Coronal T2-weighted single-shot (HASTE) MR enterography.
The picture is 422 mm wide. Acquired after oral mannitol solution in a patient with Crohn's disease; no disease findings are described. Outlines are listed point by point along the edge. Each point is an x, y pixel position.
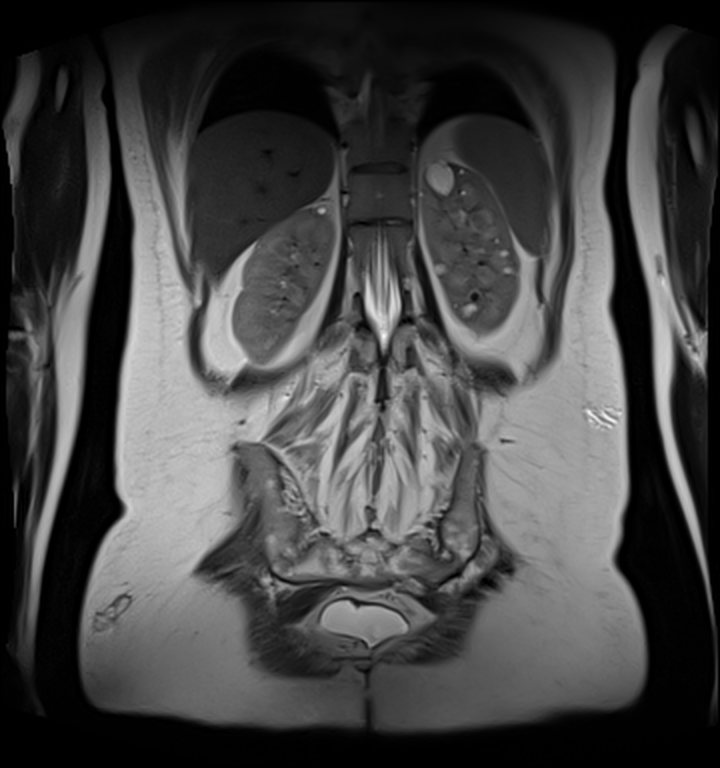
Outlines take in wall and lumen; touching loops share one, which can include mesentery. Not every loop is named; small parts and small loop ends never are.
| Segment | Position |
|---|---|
| rectum | outline (342, 596) (379, 602) (399, 610) (409, 622) (409, 631) (368, 647) (357, 639) (318, 629) (316, 618) (322, 606) |